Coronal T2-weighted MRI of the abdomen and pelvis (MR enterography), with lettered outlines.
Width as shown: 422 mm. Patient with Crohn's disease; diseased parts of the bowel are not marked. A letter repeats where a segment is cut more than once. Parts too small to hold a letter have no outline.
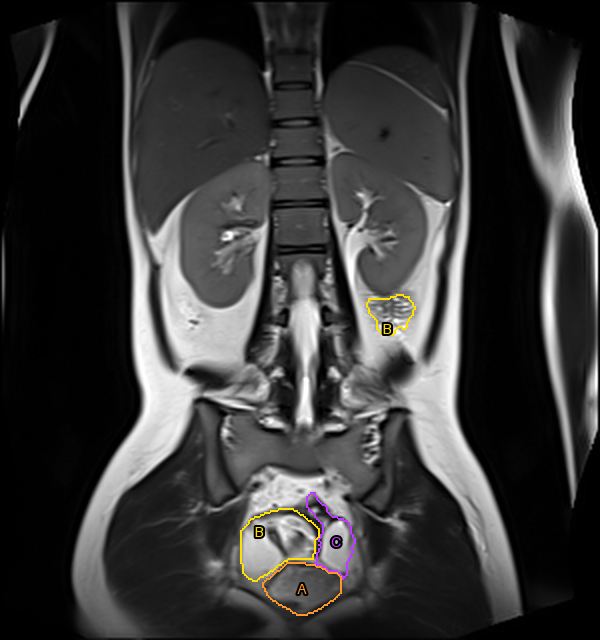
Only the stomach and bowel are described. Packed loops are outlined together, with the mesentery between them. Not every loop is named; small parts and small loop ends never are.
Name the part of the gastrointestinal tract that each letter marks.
A: rectum
B: small intestine (jejunum and ileum)
C: sigmoid colon